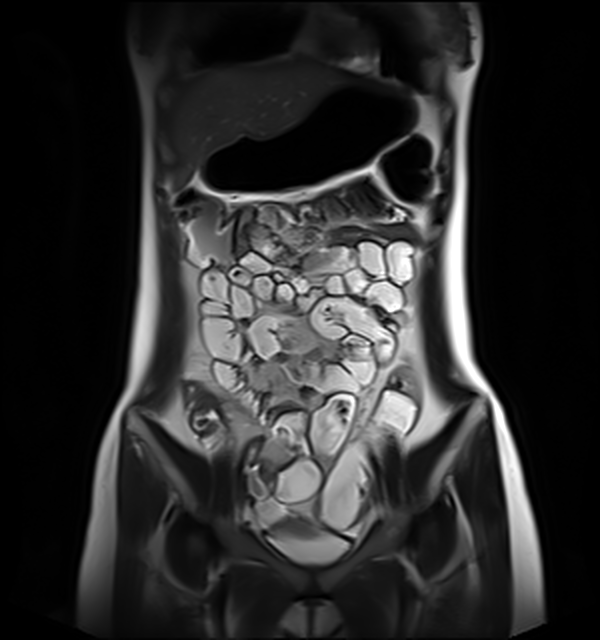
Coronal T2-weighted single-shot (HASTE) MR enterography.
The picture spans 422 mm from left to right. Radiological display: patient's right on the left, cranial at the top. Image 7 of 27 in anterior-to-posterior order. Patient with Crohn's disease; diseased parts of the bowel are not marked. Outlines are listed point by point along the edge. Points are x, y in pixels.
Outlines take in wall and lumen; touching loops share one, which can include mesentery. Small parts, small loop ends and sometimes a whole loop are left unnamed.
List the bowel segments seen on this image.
Seen on this image: the stomach on both sides of the midline, the small intestine on both sides of the midline, the transverse colon on both sides of the midline, the descending colon to the left of the midline and the sigmoid colon.
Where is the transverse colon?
Outline (362, 174) (375, 176) (391, 198) (393, 207) (379, 217) (328, 221) (318, 231) (306, 227) (279, 203) (260, 203) (255, 210) (255, 223) (243, 226) (249, 249) (235, 263) (202, 271) (184, 259) (184, 238) (178, 227) (182, 206) (172, 207) (180, 190) (197, 188) (219, 196) (228, 206) (256, 200) (297, 204); outline (410, 134) (425, 136) (433, 150) (429, 164) (433, 185) (423, 203) (402, 201) (392, 191) (378, 165) (384, 152).
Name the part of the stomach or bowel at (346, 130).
Stomach.
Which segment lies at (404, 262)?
Small intestine.
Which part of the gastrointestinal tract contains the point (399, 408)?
Descending colon.